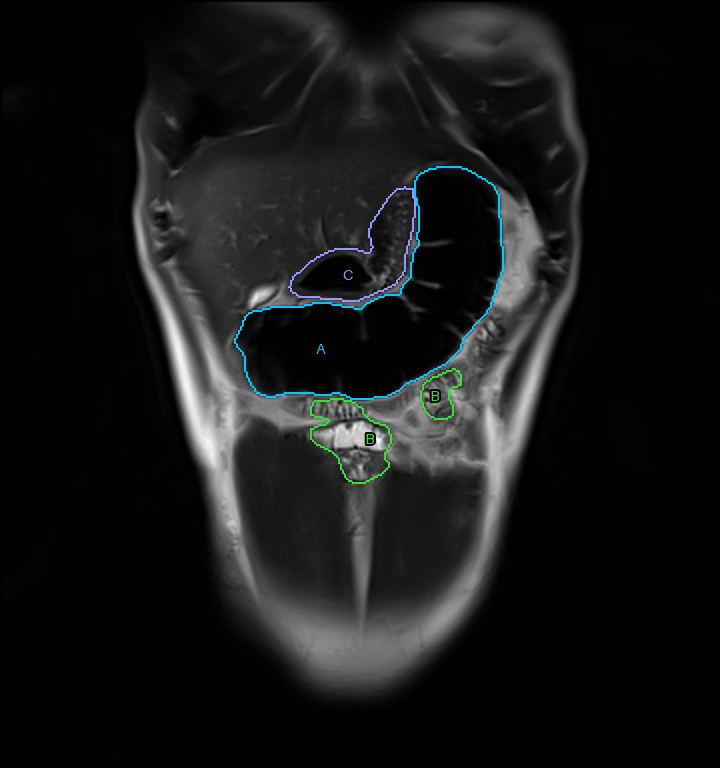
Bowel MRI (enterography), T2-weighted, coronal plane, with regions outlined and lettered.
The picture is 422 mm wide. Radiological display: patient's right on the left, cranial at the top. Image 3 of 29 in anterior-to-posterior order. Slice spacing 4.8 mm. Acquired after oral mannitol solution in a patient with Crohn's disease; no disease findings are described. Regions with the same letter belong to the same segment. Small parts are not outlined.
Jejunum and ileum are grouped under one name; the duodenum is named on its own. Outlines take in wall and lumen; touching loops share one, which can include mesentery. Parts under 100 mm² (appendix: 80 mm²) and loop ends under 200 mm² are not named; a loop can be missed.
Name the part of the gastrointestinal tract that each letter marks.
A: transverse colon
B: jejunum/ileum
C: stomach